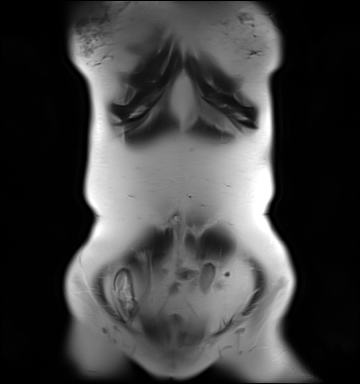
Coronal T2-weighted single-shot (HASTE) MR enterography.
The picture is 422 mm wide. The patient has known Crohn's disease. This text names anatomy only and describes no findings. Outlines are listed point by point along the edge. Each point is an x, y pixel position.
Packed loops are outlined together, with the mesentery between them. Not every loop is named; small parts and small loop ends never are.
The slice passes through the small intestine on both sides of the midline.
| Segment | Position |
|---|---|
| small intestine | outline (120, 268) (126, 268) (131, 276) (132, 292) (137, 302) (131, 314) (127, 314) (123, 310) (121, 304) (116, 300) (113, 293) (114, 275); outline (176, 269) (192, 269) (197, 274) (197, 276) (182, 280) (174, 272); outline (206, 262) (210, 262) (214, 266) (215, 276) (212, 279) (208, 292) (205, 294) (201, 290) (201, 281) (199, 278) |